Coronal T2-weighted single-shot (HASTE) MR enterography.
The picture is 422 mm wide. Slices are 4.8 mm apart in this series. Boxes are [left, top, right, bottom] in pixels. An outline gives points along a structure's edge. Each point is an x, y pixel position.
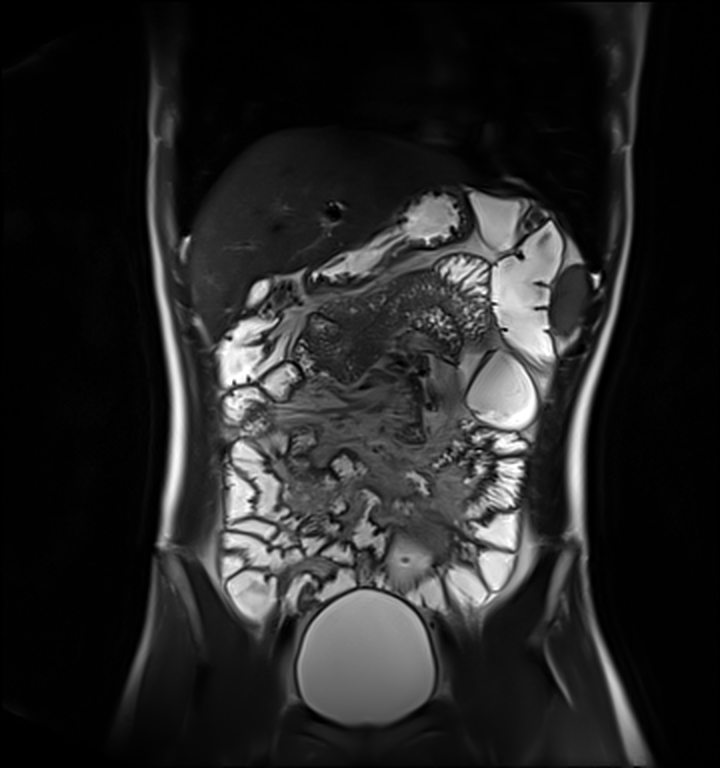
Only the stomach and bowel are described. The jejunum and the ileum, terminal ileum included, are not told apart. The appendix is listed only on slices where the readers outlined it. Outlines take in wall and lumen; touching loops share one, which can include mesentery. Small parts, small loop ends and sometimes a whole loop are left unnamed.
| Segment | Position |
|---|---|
| stomach | outline 434,184 467,190 465,197 473,206 475,231 465,241 437,251 420,251 353,289 319,293 304,289 302,276 308,268 389,224 410,196 |
| jejunum/ileum | outline 450,252 477,254 491,264 491,335 483,345 462,349 455,361 440,359 425,335 413,338 411,343 416,348 427,348 421,354 421,373 413,380 423,394 421,409 404,380 378,363 351,385 331,379 304,383 287,403 273,408 273,419 282,428 313,424 319,430 319,441 311,452 318,468 323,468 342,448 355,452 367,466 367,475 357,483 375,488 386,504 396,496 412,493 404,470 429,472 430,460 458,433 460,418 467,416 496,432 519,432 529,440 529,451 519,504 521,539 519,547 511,550 517,556 511,575 489,603 469,611 434,613 410,605 399,595 358,587 281,621 260,625 244,619 232,607 216,573 216,544 222,529 222,456 232,437 220,419 220,392 251,384 279,364 288,355 290,342 302,329 306,314 322,302 387,284 408,270 427,268, minus the area inside outline 278,464 292,478 309,480 323,488 329,494 325,505 317,511 310,509 310,498 280,475 276,469, outline 448,468 459,472 461,483 471,493 461,502 459,515 443,526 441,539 445,549 435,554 433,571 409,591 398,593 382,563 390,532 400,525 392,518 409,518 416,502 432,497 430,472 437,474, outline 348,484 357,484 351,495 346,495 342,491 342,488, outline 354,502 359,504 359,511 353,518 353,521 348,523 346,521 346,516 350,513 352,504 and outline 308,558 325,560 329,567 322,567 321,569 306,567 298,571 287,585 278,585 276,583 278,576 290,564 299,564; box [398, 418, 427, 445] |
| ascending colon | box [256, 280, 299, 319] |
| transverse colon | outline 252,310 272,320 281,318 271,335 283,342 285,357 255,381 222,389 216,381 212,350 222,334; outline 476,188 527,196 549,215 541,229 524,235 511,253 498,259 500,256 482,243 474,221 474,206 466,197 468,190 |
| descending colon | outline 548,216 563,232 567,247 563,265 551,284 549,304 557,357 547,369 538,371 502,341 490,311 490,282 494,262 511,254 524,236 541,230 |
| sigmoid colon | outline 396,526 423,536 435,554 433,571 405,593 394,589 382,563 390,532; outline 428,348 435,350 437,357 431,360 429,371 425,376 425,383 430,390 441,388 437,403 431,409 424,407 424,394 414,383 416,376 422,373 422,364 424,363 422,354; box [456, 342, 539, 431] |